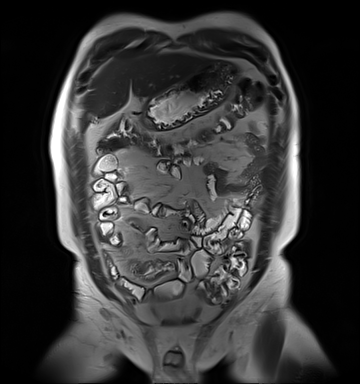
MR enterography, coronal T2-weighted HASTE.
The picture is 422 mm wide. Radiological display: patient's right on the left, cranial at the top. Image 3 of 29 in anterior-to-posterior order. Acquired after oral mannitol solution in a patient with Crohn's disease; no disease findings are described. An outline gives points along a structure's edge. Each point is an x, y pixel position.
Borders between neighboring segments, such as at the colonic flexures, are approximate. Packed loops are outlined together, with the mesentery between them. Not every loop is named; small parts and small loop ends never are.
The slice passes through the stomach on both sides of the midline, the small bowel on both sides of the midline, the transverse colon on both sides of the midline and the sigmoid colon.
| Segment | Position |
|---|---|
| stomach | outline 221,61 224,63 231,62 236,68 236,76 231,81 230,93 224,101 208,112 175,128 151,130 142,125 142,110 155,94 170,85 185,82 200,71 |
| small bowel | outline 245,133 254,134 259,145 264,149 262,154 263,167 259,173 261,180 260,192 250,209 253,215 249,229 240,238 230,239 227,251 221,256 214,257 209,274 206,274 200,280 193,278 188,281 180,298 168,299 161,297 153,292 152,287 172,277 176,277 179,273 162,272 153,280 146,282 142,281 131,271 131,266 132,264 139,266 143,262 158,259 165,263 175,261 177,254 167,251 158,254 148,254 145,251 145,234 136,231 129,221 136,222 147,231 151,226 155,225 162,240 172,240 175,237 181,236 189,237 186,232 181,232 179,229 179,223 183,216 164,214 161,217 155,217 151,213 143,213 132,206 122,208 123,216 114,223 115,232 117,234 119,232 122,237 120,246 116,247 109,243 101,242 97,235 96,226 98,214 91,207 90,203 93,195 90,188 90,182 93,178 91,169 97,156 94,152 97,142 113,136 129,139 129,146 115,154 117,160 116,172 121,174 128,184 129,202 136,197 144,196 154,205 160,202 175,209 182,208 187,199 195,199 209,208 211,219 224,209 225,200 245,196 243,190 239,190 222,195 219,199 210,199 206,186 208,177 202,170 212,162 216,163 222,170 229,172 228,184 235,185 238,183 241,180 243,169 252,161 254,162 244,137; outline 102,245 106,246 111,252 120,276 125,276 130,281 140,283 146,288 145,293 139,302 126,290 119,286 113,279 108,277 107,267 102,256; outline 191,149 194,150 197,154 204,155 204,160 199,164 192,163 189,166 184,166 182,161 179,162 181,168 181,178 179,180 166,173 161,173 156,169 157,161 160,160 160,158 175,157 178,160 182,161 |
| transverse colon | outline 241,76 261,81 265,89 264,100 261,106 238,119 228,132 219,133 212,139 194,145 183,158 155,156 140,147 130,147 130,139 119,135 113,135 99,140 108,131 110,126 119,120 121,114 126,114 133,118 138,128 147,135 170,143 184,141 202,128 209,129 213,127 216,120 225,114 225,107 235,97 235,85 |
| sigmoid colon | outline 240,239 248,239 252,243 252,255 248,260 247,271 239,280 239,286 230,292 222,303 218,305 208,304 199,298 194,291 194,287 206,275 209,276 211,271 221,263 222,256 229,250 229,246 233,243 233,240 |